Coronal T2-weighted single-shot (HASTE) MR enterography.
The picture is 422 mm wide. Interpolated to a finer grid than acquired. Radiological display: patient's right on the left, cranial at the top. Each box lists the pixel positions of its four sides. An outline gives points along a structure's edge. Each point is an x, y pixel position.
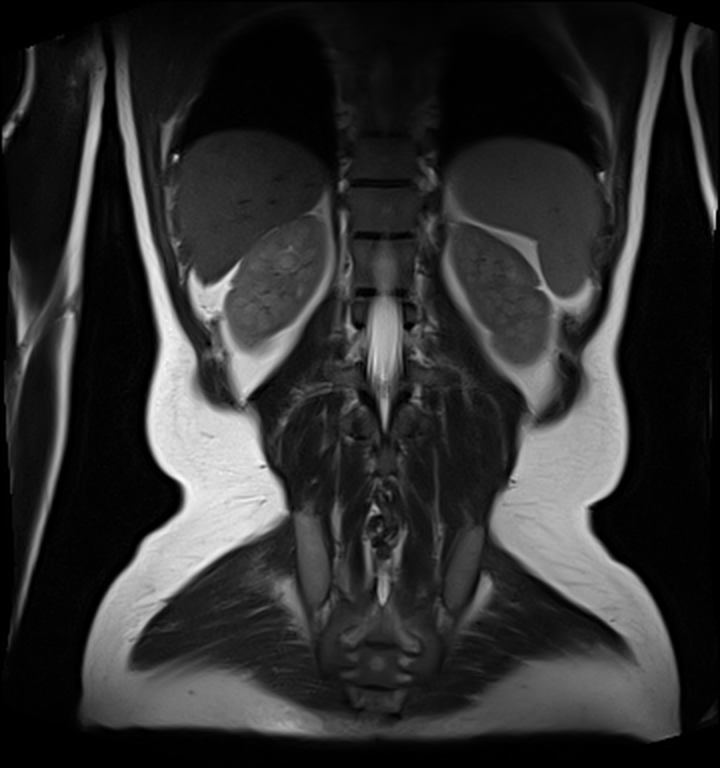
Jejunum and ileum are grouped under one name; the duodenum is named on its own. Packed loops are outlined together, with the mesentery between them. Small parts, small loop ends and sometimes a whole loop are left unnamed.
This image shows no part of the stomach, small intestine, colon or rectum.